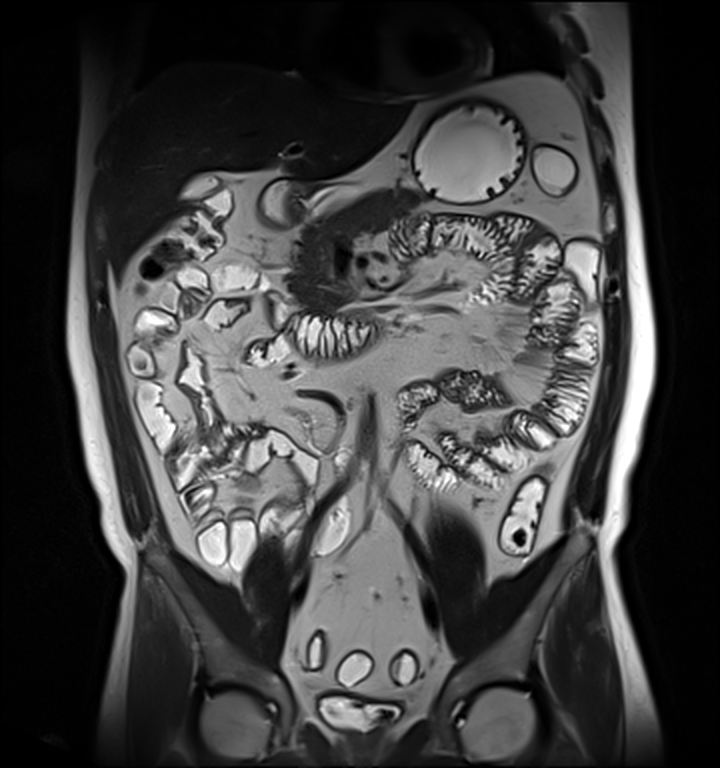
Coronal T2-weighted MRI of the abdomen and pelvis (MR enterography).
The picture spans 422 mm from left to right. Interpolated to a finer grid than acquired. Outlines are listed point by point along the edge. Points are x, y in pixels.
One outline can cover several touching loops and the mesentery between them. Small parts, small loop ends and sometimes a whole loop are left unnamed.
This slice shows the stomach on both sides of the midline, the duodenum, the small intestine on both sides of the midline, the cecum on the patient's right, the ascending colon on the patient's right, the transverse colon on both sides of the midline, the descending colon on the patient's left and the sigmoid colon on both sides of the midline.
{"stomach": "outline 320,180 353,180 361,188 361,193 342,201 323,215 290,223 284,213 284,198 294,182 305,184; outline 466,96 485,96 513,110 527,132 527,157 517,181 503,195 481,205 448,205 420,189 410,169 410,148 420,126 436,110", "duodenum": "outline 278,176 293,180 283,198 283,213 291,224 285,229 268,227 256,209 258,192 268,180; outline 298,310 318,314 367,310 387,324 387,337 341,365 312,365 284,337 290,316; outline 388,224 399,230 401,243 407,250 409,263 405,267 400,267 388,251 388,240 384,235", "small intestine": "outline 190,260 199,260 206,270 226,262 245,262 261,270 291,306 293,313 283,337 293,351 285,361 267,369 242,363 242,348 252,338 270,333 257,295 251,313 219,333 210,331 197,317 182,321 177,335 153,348 163,386 163,405 177,422 181,436 175,451 162,455 150,441 134,407 136,378 130,373 124,354 134,339 136,312 153,304 162,280 176,266 189,264; outline 184,338 193,340 205,358 207,385 230,422 259,420 279,428 302,448 315,452 321,464 315,497 301,522 299,541 286,547 277,537 264,537 239,571 210,565 200,557 194,543 198,528 180,509 170,483 174,479 174,464 186,452 210,453 210,448 194,433 190,400 174,385, not counting the area inside outline 274,458 283,458 297,474 301,482 297,501 279,497 270,499 257,515 249,507 236,507 227,517 216,513 214,500 218,493 218,478 253,478; outline 342,496 351,500 347,539 333,553 314,555 312,540; outline 498,210 531,216 555,232 561,242 561,267 585,298 585,315 599,330 599,361 591,378 585,415 573,435 536,453 527,467 506,475 495,491 462,483 453,491 436,493 424,487 412,473 402,455 402,442 409,436 439,454 436,434 442,430 455,432 468,444 478,430 497,434 502,429 502,418 510,410 527,410 542,397 552,360 545,353 528,355 529,305 511,301 480,305 472,299 480,282 490,273 487,263 449,249 410,261 396,224 416,212 485,216; outline 446,368 479,370 495,376 511,394 513,405 466,413 440,399 424,409 413,429 406,433 396,407 398,390 414,380 429,380", "cecum": "outline 188,434 195,434 197,439 209,448 209,453 186,451 173,464 173,479 170,481 164,465 164,456 171,456 182,436", "ascending colon": "outline 154,254 158,260 165,260 166,262 179,265 176,265 169,273 166,273 159,279 144,277 142,275 142,266", "transverse colon": "outline 218,190 231,192 233,211 223,226 223,243 215,255 203,261 194,257 189,263 158,259 152,248 164,239 164,232 176,216 192,202 201,202; outline 540,142 561,146 575,156 579,177 571,193 550,197 532,181 530,150", "descending colon": "outline 534,466 549,466 551,468 549,472 551,485 512,485 516,483 516,480 521,480 528,474 531,474; outline 576,236 593,238 601,248 597,297 591,301 562,267 562,248 566,240", "sigmoid colon": "outline 316,628 323,628 327,634 327,663 321,671 304,671 304,648; outline 354,648 367,650 375,660 375,669 359,685 342,687 334,681 334,668 338,660; outline 400,648 411,648 421,664 421,677 405,687 394,685 388,677 388,660; outline 516,486 549,486 537,543 523,559 504,555 496,547 496,528"}